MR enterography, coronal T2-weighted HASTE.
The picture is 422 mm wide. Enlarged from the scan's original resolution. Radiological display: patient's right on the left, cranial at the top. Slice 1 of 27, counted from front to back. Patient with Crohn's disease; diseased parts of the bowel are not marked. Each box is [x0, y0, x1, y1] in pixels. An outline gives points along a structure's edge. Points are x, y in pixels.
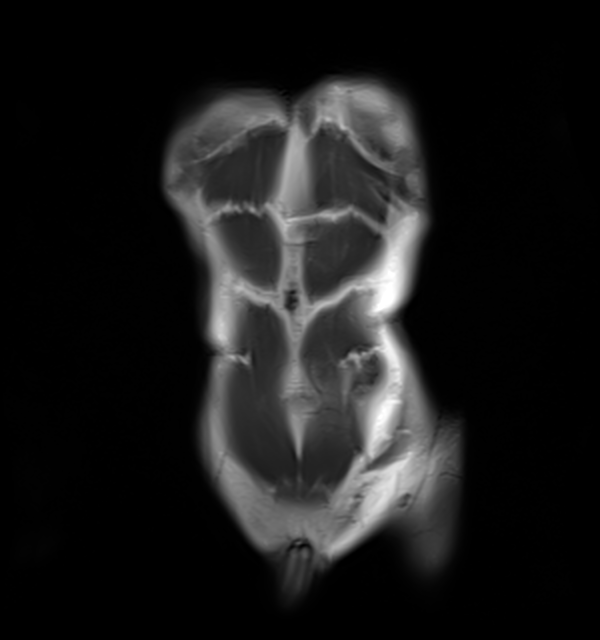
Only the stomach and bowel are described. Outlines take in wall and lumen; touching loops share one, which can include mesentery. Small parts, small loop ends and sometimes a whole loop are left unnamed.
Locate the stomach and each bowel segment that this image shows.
This image shows no part of the stomach, small intestine, colon or rectum.